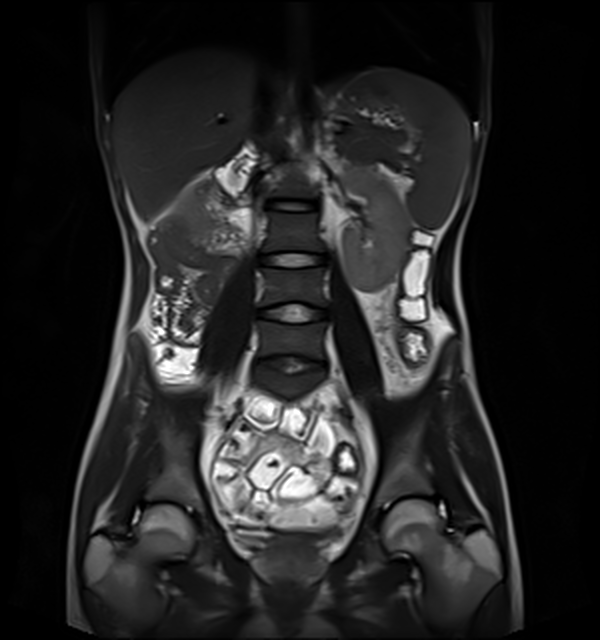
MR enterography, coronal T2-weighted HASTE.
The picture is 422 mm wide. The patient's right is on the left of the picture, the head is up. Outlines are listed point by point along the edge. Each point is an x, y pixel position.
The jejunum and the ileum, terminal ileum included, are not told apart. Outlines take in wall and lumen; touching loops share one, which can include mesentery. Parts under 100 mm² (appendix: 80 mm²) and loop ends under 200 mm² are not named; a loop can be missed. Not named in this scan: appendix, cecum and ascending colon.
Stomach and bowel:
- Stomach: outline (356, 102) (383, 106) (393, 110) (401, 116) (401, 125) (395, 129) (390, 129) (370, 123) (367, 119) (356, 115) (354, 111)
- Duodenum: outline (246, 140) (255, 144) (259, 161) (245, 188) (245, 199) (232, 203) (226, 199) (222, 188) (216, 183) (214, 174)
- Small intestine: outline (204, 182) (211, 182) (218, 194) (221, 188) (227, 204) (225, 207) (235, 214) (237, 225) (245, 232) (245, 249) (219, 278) (219, 289) (201, 334) (193, 379) (179, 385) (166, 385) (156, 375) (152, 361) (154, 344) (150, 343) (148, 335) (150, 280) (158, 267) (148, 245) (148, 236) (162, 227) (172, 210) (195, 216) (194, 198), excluding the area inside outline (184, 268) (189, 268) (190, 270) (195, 270) (197, 273) (188, 273) (187, 271) (184, 271); outline (254, 394) (267, 394) (288, 406) (309, 408) (314, 414) (319, 412) (329, 420) (337, 443) (331, 457) (317, 464) (315, 475) (320, 482) (325, 482) (330, 472) (359, 480) (359, 491) (347, 509) (336, 511) (317, 523) (300, 525) (289, 521) (254, 521) (241, 513) (232, 513) (222, 505) (210, 481) (210, 466) (232, 422) (240, 415) (244, 400), excluding the area inside outline (274, 430) (301, 444) (301, 453) (305, 461) (303, 463) (288, 463) (279, 451) (270, 449) (260, 453) (245, 469) (242, 469) (246, 458) (251, 456) (256, 449) (260, 436) and outline (284, 504) (293, 504) (289, 519) (286, 519) (284, 515)
- Descending colon: outline (412, 228) (421, 228) (435, 236) (427, 280) (429, 317) (423, 324) (431, 336) (431, 351) (427, 361) (417, 367) (408, 367) (404, 363) (394, 341) (394, 296) (398, 272) (410, 249) (408, 234)
- Sigmoid colon: outline (340, 442) (351, 444) (357, 454) (357, 477) (332, 471) (332, 454)